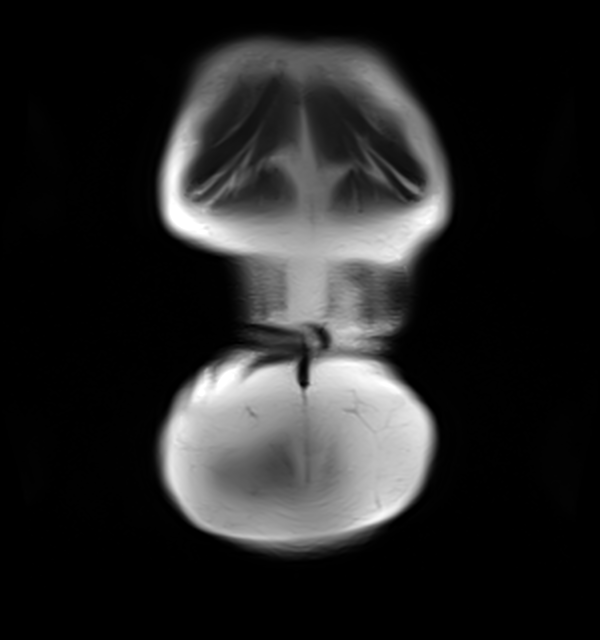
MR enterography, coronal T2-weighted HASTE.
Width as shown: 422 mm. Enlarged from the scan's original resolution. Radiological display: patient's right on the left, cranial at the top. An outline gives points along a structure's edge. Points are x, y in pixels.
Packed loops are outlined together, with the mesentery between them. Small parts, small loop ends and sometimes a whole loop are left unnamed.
This image shows no part of the stomach, small intestine, colon or rectum.